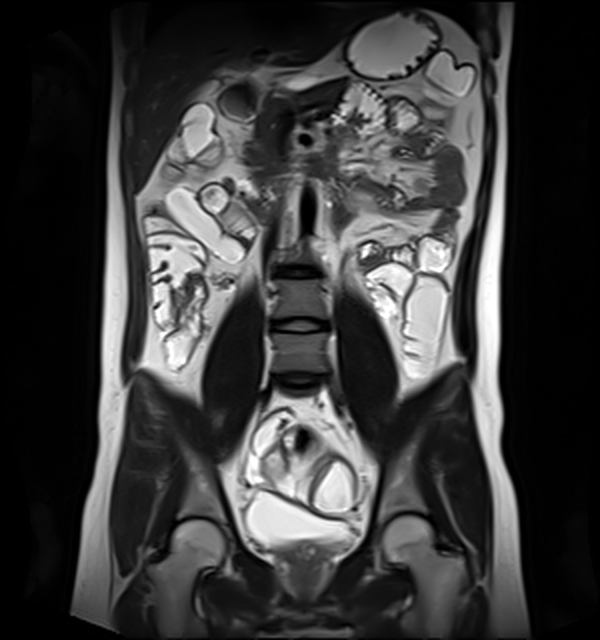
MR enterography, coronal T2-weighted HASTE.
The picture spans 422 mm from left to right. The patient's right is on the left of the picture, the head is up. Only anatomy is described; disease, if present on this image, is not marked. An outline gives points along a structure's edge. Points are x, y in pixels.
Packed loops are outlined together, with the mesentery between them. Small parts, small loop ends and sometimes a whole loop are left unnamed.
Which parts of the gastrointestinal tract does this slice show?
Seen on this image: the stomach to the left of the midline, the duodenum, the small intestine (jejunum and ileum) on both sides of the midline, the cecum to the right of the midline, the ascending colon to the right of the midline, the transverse colon on both sides of the midline, the descending colon to the left of the midline and the sigmoid colon.
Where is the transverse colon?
Outline 196,102 205,102 213,108 217,131 210,131 203,123 180,125 184,110; outline 442,48 447,48 460,64 469,62 475,66 473,87 451,106 453,119 447,127 428,121 418,107 424,66.
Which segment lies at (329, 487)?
Sigmoid colon.
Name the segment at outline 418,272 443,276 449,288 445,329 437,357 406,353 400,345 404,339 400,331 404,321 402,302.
Descending colon.
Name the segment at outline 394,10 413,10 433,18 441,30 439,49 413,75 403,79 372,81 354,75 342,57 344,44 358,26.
Stomach.
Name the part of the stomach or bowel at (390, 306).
Small intestine (jejunum and ileum).
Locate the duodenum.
Outline 234,82 249,82 257,94 257,115 251,123 230,121 216,107 216,96; outline 272,180 289,180 289,189 283,200 285,205 273,221 260,223 252,213 254,200 258,197 256,184 259,186; outline 334,112 347,122 337,142 337,155 345,175 343,193 330,209 324,205 322,182 316,175 314,160 332,145 330,116.